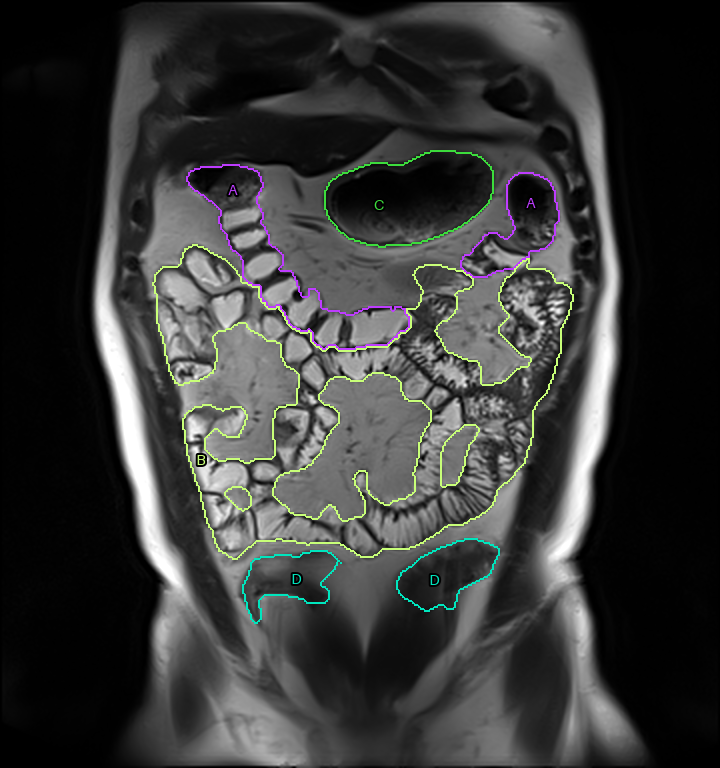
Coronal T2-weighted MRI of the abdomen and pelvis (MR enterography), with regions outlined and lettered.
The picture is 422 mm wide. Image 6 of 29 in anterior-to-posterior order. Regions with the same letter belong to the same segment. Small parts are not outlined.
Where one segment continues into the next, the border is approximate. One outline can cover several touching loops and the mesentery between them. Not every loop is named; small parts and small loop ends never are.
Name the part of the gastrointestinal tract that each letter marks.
A: transverse colon
B: jejunum/ileum
C: stomach
D: sigmoid colon